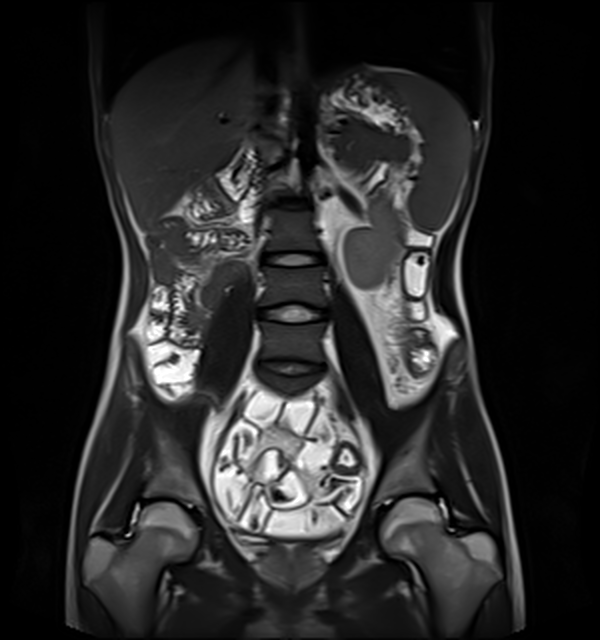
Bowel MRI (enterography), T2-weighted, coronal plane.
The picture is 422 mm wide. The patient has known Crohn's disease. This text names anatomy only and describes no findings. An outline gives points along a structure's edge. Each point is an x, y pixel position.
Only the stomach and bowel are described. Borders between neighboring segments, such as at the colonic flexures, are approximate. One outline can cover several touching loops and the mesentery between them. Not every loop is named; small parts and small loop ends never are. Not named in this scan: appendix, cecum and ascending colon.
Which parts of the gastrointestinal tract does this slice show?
This slice shows the stomach on the patient's left, the duodenum on the patient's right, the small intestine (jejunum and ileum) on both sides of the midline, the descending colon on the patient's left and the sigmoid colon on the patient's left.
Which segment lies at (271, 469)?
Small intestine (jejunum and ileum).
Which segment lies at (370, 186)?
Stomach.
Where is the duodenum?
Outline 244,142 253,142 261,152 263,195 257,206 257,217 249,223 240,221 238,200 216,181 216,176 222,173 222,168.
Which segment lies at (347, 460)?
Sigmoid colon.